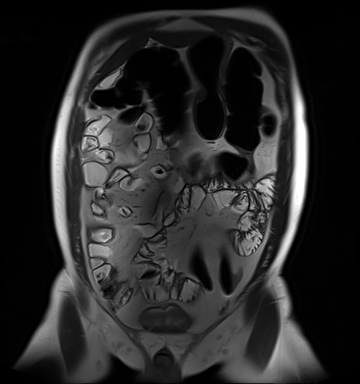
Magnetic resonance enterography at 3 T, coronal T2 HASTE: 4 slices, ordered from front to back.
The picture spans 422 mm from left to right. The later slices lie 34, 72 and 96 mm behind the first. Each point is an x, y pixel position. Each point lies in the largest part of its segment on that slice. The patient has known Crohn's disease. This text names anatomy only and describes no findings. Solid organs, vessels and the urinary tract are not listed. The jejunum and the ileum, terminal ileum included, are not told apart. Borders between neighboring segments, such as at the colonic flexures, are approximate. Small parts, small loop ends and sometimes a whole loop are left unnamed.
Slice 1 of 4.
Stomach (212, 51), small intestine (268, 182), transverse colon (158, 71), descending colon (268, 122), sigmoid colon (228, 280).
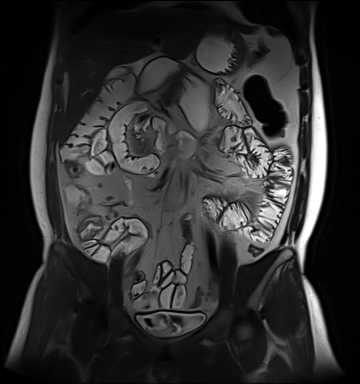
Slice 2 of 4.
Stomach (218, 52), duodenum (161, 70), small intestine (283, 192), ascending colon (111, 99), transverse colon (261, 50), descending colon (270, 112), sigmoid colon (199, 294).
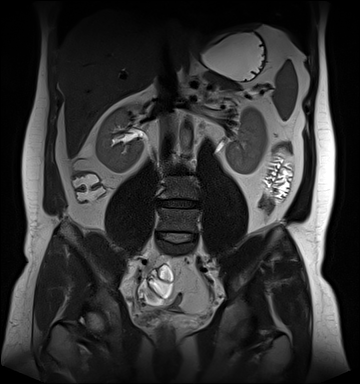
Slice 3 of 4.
Stomach (241, 56), small intestine (165, 268), ascending colon (88, 185), descending colon (265, 203), sigmoid colon (175, 307), rectum (166, 336).
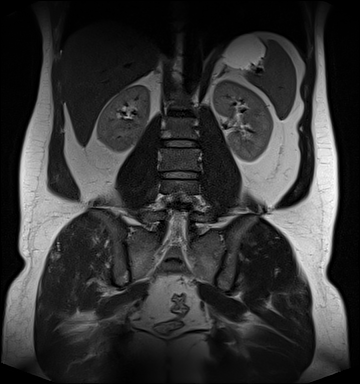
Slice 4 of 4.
Stomach (246, 52), rectum (165, 328).
In order along the tract: stomach (slices 1, 2, 3 and 4); duodenum (slice 2); small intestine (slices 1, 2 and 3); ascending colon (slices 2 and 3); transverse colon (slices 1 and 2); descending colon (slices 1, 2 and 3); sigmoid colon (slices 1, 2 and 3); rectum (slices 3 and 4).